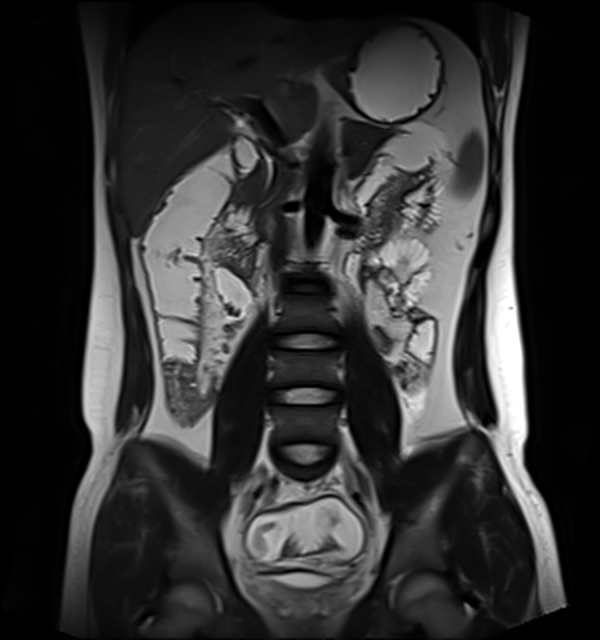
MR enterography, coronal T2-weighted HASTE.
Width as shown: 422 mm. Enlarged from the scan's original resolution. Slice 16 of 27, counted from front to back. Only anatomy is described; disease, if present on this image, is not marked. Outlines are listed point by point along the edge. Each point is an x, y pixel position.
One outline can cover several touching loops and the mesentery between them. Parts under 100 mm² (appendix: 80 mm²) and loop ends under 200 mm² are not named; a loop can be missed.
{"stomach": "outline 394,22 425,22 443,54 443,85 427,113 421,117 413,121 382,123 356,113 338,88 340,72 346,67 348,56 358,49 356,44", "duodenum": "outline 230,202 253,206 259,239 267,240 271,244 271,263 277,270 277,277 275,291 269,297 256,297 250,291 246,276 250,273 252,250 246,247 243,239 222,225 222,214; outline 234,132 247,134 261,148 261,161 247,177 238,177 232,153", "small bowel": "outline 220,232 229,234 249,262 249,271 240,273 237,277 251,292 251,303 247,306 243,325 233,340 227,359 219,369 206,373 204,366 210,363 224,319 224,304 214,295 210,275 222,263 214,239; outline 396,178 399,185 383,204 381,241 413,236 425,244 433,264 433,273 421,294 419,305 437,320 435,361 429,366 429,375 415,397 406,397 394,379 394,364 404,353 404,342 412,331 412,322 390,315 384,288 362,275 362,252 372,235 372,200, minus the area inside outline 402,262 407,266 407,269 411,273 405,278 403,283 400,283 394,270; outline 424,172 429,172 443,184 441,221 431,233 418,229 413,223 404,229 402,216 398,213 404,205 400,198 422,183 412,183 410,180", "appendix": "outline 214,372 217,372 215,383 219,384 219,389 211,405 206,407 206,390 210,383 210,376", "cecum": "outline 166,358 179,358 177,375 193,382 199,395 205,398 205,407 209,408 209,413 187,431 174,427 164,413 160,364", "ascending colon": "outline 184,172 225,196 223,213 201,238 205,285 201,333 197,338 199,361 195,371 180,363 179,357 166,357 163,363 158,361 152,310 148,307 144,272 138,259 138,242 146,233 152,212 164,203 168,184", "transverse colon": "outline 230,140 235,179 225,188 224,195 192,175 188,168 209,160 218,146", "descending colon": "outline 398,122 423,122 439,128 451,138 455,159 450,159 445,151 440,151 431,160 429,171 411,175 398,171 395,179 378,189 373,196 369,206 371,235 361,252 364,297 342,275 342,262 346,252 356,249 356,240 364,233 362,212 354,201 352,190 374,165 384,140 396,133", "sigmoid colon": "outline 318,494 341,496 365,521 360,521 335,547 319,553 284,557 273,563 256,563 246,555 244,532 256,512 288,500", "rectum": "outline 360,522 367,524 369,535 363,553 357,558 357,561 349,565 320,565 315,561 278,561 291,560 298,556 311,556 331,550 344,538 347,538"}